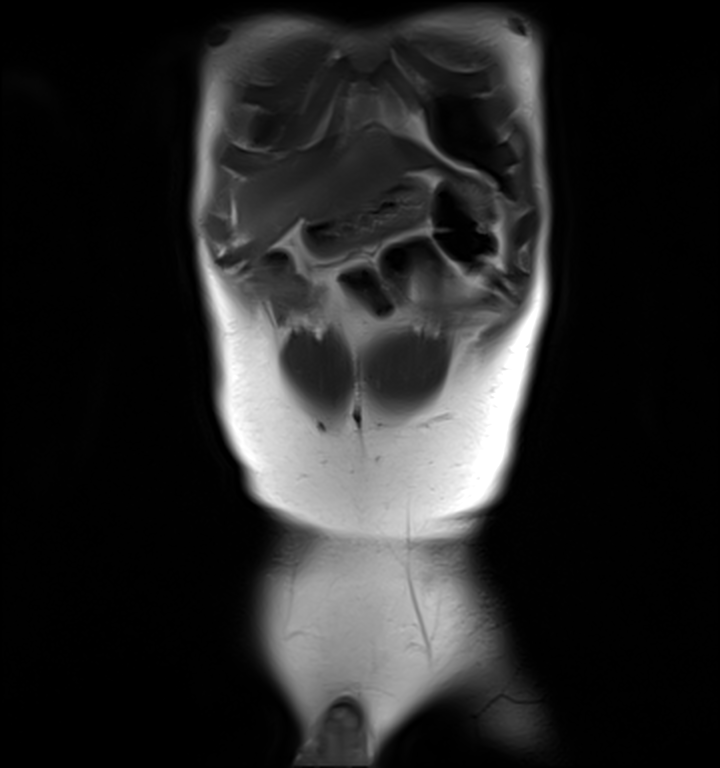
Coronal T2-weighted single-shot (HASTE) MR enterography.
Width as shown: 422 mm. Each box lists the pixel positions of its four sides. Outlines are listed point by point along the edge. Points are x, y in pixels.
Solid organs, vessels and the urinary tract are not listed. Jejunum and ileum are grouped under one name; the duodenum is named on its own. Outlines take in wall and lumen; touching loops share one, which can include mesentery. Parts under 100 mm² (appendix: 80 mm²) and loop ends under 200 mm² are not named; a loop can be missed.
The stomach lies at outline (410, 176) (423, 178) (431, 194) (431, 207) (415, 227) (377, 245) (331, 257) (316, 257) (306, 251) (300, 241) (304, 222) (379, 194).
The transverse colon is seen at outline (442, 180) (469, 184) (493, 200) (493, 221) (487, 227) (497, 238) (497, 253) (477, 273) (466, 273) (444, 255) (449, 270) (445, 279) (410, 275) (407, 297) (394, 303) (391, 313) (378, 317) (342, 289) (338, 276) (354, 266) (377, 268) (382, 250) (394, 242) (412, 236) (431, 238) (436, 231) (432, 221) (434, 192).